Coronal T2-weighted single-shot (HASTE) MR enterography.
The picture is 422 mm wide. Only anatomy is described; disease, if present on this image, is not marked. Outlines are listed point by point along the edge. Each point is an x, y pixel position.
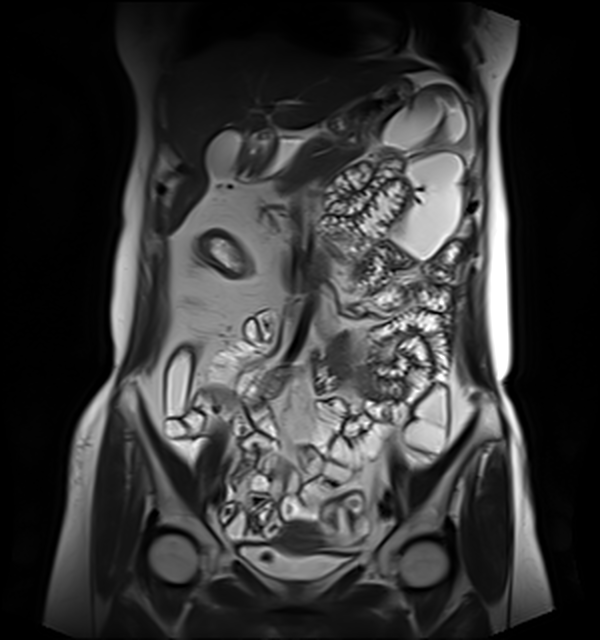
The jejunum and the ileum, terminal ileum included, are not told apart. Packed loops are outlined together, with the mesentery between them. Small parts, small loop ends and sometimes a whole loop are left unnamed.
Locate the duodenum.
Outline 262,126 271,126 277,132 275,141 263,149 248,147 246,136; outline 316,250 321,250 327,254 327,263 331,268 331,275 326,275 321,281 314,279 314,252.
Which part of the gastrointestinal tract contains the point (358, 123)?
Stomach.
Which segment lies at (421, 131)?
Transverse colon.
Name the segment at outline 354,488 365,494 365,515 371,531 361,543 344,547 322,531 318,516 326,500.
Sigmoid colon.
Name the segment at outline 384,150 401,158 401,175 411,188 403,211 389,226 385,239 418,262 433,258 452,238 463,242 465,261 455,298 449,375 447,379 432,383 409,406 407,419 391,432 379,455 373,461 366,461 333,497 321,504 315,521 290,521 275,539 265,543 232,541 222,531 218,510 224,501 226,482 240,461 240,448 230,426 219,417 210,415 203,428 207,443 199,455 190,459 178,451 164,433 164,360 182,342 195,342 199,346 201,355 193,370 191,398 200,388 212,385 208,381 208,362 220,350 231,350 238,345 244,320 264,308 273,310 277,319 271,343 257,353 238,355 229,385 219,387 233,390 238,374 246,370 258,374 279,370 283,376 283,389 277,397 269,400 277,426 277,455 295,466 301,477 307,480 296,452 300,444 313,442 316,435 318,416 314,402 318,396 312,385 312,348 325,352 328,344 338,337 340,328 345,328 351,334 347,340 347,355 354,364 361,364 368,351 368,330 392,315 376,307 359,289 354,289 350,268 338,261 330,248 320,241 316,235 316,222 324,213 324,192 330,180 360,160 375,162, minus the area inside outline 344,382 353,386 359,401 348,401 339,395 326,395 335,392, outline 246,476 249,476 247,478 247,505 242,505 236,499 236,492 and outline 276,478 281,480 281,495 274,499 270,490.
Small intestine (jejunum and ileum).
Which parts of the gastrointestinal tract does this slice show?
The slice passes through the stomach on both sides, the duodenum, the small intestine (jejunum and ileum) on both sides, the transverse colon on both sides and the sigmoid colon.